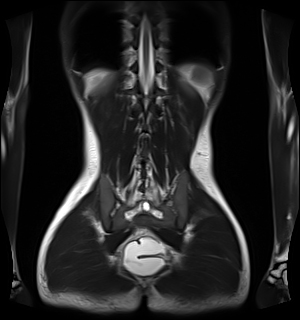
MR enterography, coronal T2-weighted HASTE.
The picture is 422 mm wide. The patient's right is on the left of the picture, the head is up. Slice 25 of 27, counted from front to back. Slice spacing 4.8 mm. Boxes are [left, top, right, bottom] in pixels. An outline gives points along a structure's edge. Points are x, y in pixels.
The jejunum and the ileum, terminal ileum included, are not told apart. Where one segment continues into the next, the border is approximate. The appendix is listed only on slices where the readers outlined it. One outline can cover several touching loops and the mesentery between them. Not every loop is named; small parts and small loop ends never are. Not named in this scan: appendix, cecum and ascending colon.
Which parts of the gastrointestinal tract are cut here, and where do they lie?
The rectum is seen at box [122, 236, 165, 277].